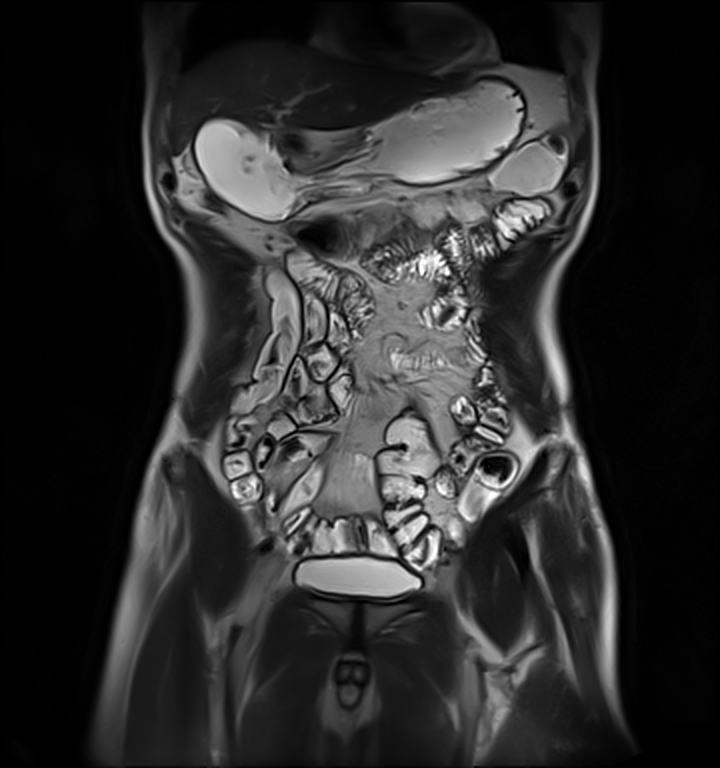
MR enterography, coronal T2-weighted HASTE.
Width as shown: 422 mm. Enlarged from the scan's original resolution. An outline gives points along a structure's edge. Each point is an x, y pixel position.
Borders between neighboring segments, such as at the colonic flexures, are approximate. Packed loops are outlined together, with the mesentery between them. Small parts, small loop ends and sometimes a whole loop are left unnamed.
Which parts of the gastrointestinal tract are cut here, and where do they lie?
The slice passes through the stomach on both sides of the midline, the duodenum to the right of the midline, the small intestine (jejunum and ileum) on both sides of the midline, the transverse colon on both sides of the midline and the sigmoid colon.
The stomach occupies outline 484,74 505,76 523,90 527,100 525,127 517,143 485,173 453,183 408,187 388,181 365,191 336,191 285,221 266,223 244,217 214,195 194,165 188,147 190,128 200,116 231,114 275,136 275,147 296,170 313,172 325,166 364,124 387,116 424,94 457,90.
The duodenum lies at outline 280,134 299,136 303,140 303,151 289,157 282,153 276,147 276,136.
The small intestine (jejunum and ileum) lies in 2 separate regions: outline 510,196 547,198 555,204 555,215 479,272 485,306 483,337 507,396 513,424 505,445 482,449 469,462 469,471 453,497 442,497 431,485 428,487 426,478 442,467 446,452 460,435 448,413 448,404 458,394 472,393 476,366 464,359 466,340 461,331 440,333 420,325 418,312 436,293 429,281 412,279 390,285 370,279 375,315 349,354 355,376 351,411 331,426 333,441 321,456 325,483 311,505 324,518 375,514 407,565 401,559 367,553 343,557 296,557 286,553 278,528 266,523 257,507 236,503 220,471 224,424 240,386 250,379 256,352 270,329 268,296 262,285 264,264 279,260 286,250 301,244 322,260 351,266 370,246 408,222 428,236 450,224 469,230, excluding the area inside outline 266,408 269,410 269,413 262,419 262,410 and outline 270,464 287,466 295,472 287,487 276,489 268,485 264,472; outline 392,350 403,350 417,358 417,369 409,375 396,375 390,365.
The transverse colon occupies outline 558,126 563,126 571,138 569,171 561,185 541,197 506,195 487,217 473,225 460,225 448,217 437,233 424,233 406,217 399,225 390,227 385,237 362,243 361,255 355,261 332,261 284,233 290,220 335,216 361,210 374,202 389,202 401,208 408,196 477,182 512,148.
The sigmoid colon occupies outline 408,406 415,406 427,418 441,460 441,467 425,478 425,493 419,500 432,526 443,528 456,513 458,492 470,477 470,462 482,450 507,450 519,458 519,477 465,526 461,543 448,541 443,553 427,569 412,569 400,555 394,538 382,527 382,486 374,463 380,450 392,449 384,443 386,424.